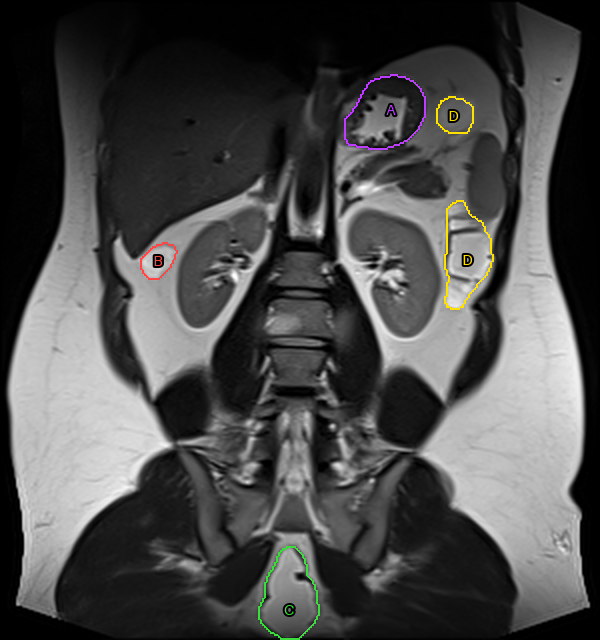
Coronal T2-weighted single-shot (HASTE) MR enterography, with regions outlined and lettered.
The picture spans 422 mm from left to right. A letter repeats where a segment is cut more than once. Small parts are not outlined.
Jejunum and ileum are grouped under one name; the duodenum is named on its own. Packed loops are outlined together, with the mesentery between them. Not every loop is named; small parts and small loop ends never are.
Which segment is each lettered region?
A: stomach
B: ascending colon
C: rectum
D: descending colon